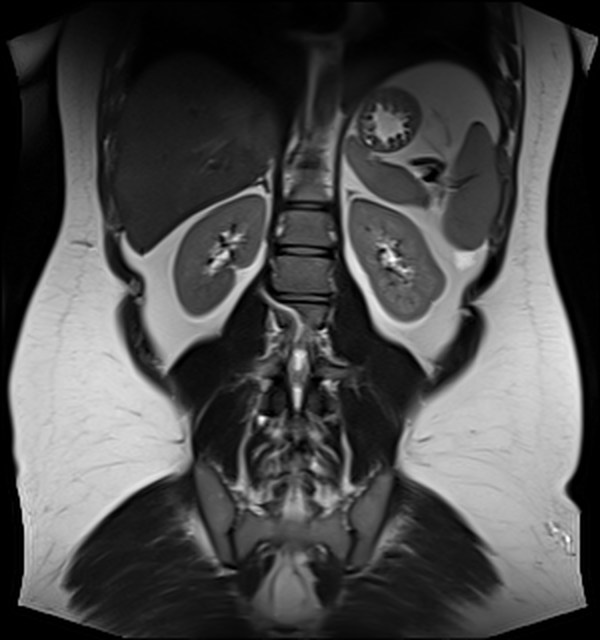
Coronal T2-weighted single-shot (HASTE) MR enterography.
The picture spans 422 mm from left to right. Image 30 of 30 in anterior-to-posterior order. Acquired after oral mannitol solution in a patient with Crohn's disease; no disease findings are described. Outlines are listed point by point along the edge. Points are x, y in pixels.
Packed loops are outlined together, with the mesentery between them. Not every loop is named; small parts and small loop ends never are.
Gastrointestinal tract on this slice:
- Stomach: outline 386,88 405,90 417,102 421,121 413,139 405,147 397,151 374,151 362,143 356,120 362,106
- Descending colon: outline 456,252 469,252 470,254 473,254 473,263 465,269 458,269 454,265 454,254
- Rectum: outline 282,564 295,566 307,586 307,601 295,615 276,615 270,605 270,582